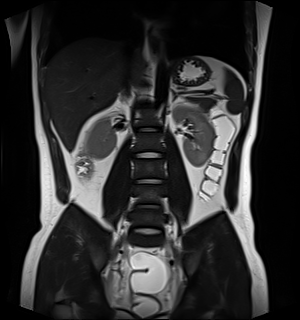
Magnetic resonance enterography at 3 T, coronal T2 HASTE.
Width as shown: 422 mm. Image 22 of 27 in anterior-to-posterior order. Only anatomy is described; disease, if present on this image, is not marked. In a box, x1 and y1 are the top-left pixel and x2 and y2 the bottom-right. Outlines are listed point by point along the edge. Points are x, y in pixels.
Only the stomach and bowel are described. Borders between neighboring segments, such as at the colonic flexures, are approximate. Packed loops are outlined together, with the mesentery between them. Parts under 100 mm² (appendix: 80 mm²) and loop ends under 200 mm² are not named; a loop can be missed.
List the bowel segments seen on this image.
This slice shows the stomach on the left side, the ascending colon on the right side, the descending colon on the left side, the sigmoid colon and the rectum.
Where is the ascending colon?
Box x1=75 y1=150 x2=93 y2=179.
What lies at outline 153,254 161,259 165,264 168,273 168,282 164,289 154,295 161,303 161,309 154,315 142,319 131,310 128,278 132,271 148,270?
Rectum.
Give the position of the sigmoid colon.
Box x1=128 y1=251 x2=152 y2=270.
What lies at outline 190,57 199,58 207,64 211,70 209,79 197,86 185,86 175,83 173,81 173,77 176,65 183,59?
Stomach.
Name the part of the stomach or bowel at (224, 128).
Descending colon.